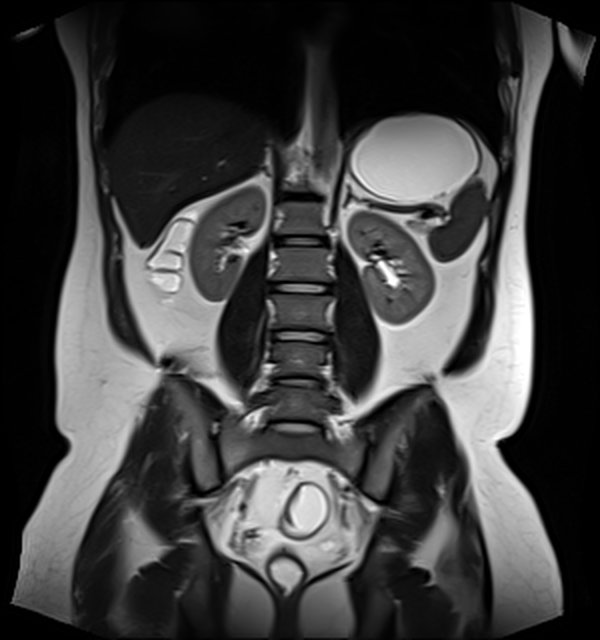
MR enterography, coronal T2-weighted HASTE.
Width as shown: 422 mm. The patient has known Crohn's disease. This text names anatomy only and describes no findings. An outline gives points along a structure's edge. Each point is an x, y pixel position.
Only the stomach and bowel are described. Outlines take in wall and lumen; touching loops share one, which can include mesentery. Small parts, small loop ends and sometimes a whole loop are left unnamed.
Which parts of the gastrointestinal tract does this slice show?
This slice shows the stomach on the left side, the ascending colon on the right side, the sigmoid colon and the rectum.
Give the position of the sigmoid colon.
Outline 296,482 315,482 321,488 321,491 319,493 302,495 295,499 290,497 284,505 286,496 292,491.
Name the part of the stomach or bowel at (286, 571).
Rectum.
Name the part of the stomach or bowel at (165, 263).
Ascending colon.